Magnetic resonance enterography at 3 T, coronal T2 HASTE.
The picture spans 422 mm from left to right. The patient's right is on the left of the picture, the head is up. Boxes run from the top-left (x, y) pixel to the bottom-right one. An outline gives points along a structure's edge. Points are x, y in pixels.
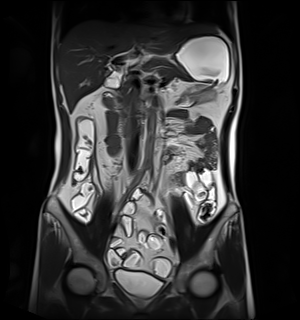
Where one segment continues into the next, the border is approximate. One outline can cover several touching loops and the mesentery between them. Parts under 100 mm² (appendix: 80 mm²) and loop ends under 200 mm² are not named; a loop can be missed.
The stomach is seen at box (173, 34) to (230, 83).
The duodenum appears in 2 parts: box (101, 69) to (123, 98); box (136, 112) to (148, 123).
The jejunum/ileum appears in 8 parts: outline 95,165 97,165 98,168 99,179 103,191 99,196 97,196 94,193 91,196 86,205 86,208 91,213 91,217 89,221 84,222 73,213 70,200 79,191 81,184 87,180 88,175; box (103, 97) to (112, 108); box (103, 111) to (120, 155); box (106, 236) to (127, 267); outline 141,183 147,184 148,194 144,194 135,202 136,210 133,214 122,214 123,206 129,199 129,197 134,189; outline 158,208 162,209 166,215 167,235 161,247 157,250 154,250 145,248 137,241 136,237 141,229 144,229 150,233 154,231 154,225 159,221 154,216 154,212; box (160, 146) to (176, 164); outline 171,109 186,109 189,115 188,118 192,122 199,116 204,116 212,121 216,129 217,164 216,169 212,172 214,182 211,184 206,198 200,203 198,202 192,206 180,194 174,191 175,183 171,179 171,176 178,171 185,171 188,168 187,163 189,160 194,161 203,156 203,153 195,143 203,135 184,134 183,131 187,122 180,118 169,116 168,112.
Cecum: box (71, 171) to (83, 186).
The ascending colon is seen at box (73, 115) to (96, 178).
Transverse colon: box (175, 84) to (217, 107).
The descending colon occupies outline 213,183 216,186 216,209 205,222 201,223 197,220 196,215 200,204 207,198 208,192.
The sigmoid colon appears in 3 parts: box (120, 215) to (133, 237); box (122, 248) to (143, 269); box (149, 256) to (172, 278).